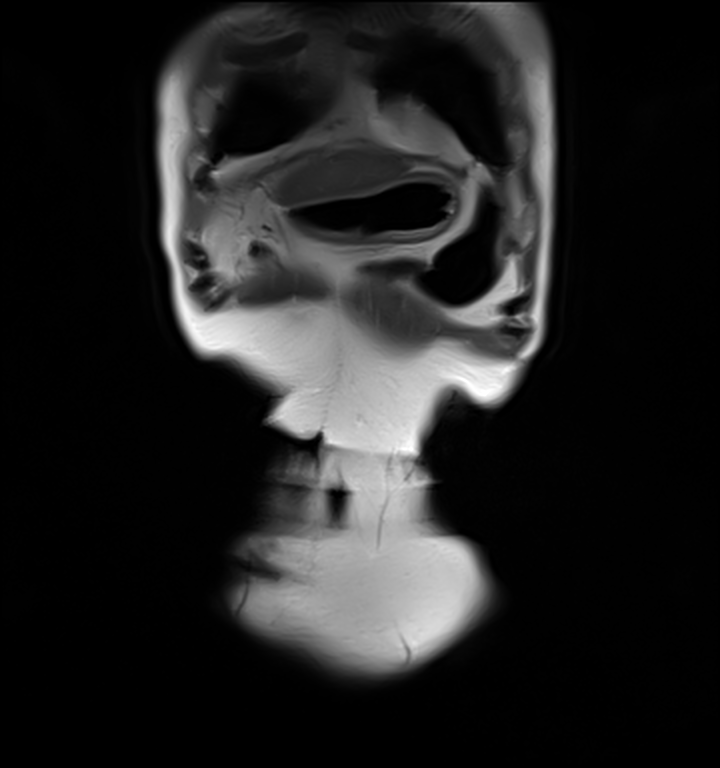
Magnetic resonance enterography at 3 T, coronal T2 HASTE.
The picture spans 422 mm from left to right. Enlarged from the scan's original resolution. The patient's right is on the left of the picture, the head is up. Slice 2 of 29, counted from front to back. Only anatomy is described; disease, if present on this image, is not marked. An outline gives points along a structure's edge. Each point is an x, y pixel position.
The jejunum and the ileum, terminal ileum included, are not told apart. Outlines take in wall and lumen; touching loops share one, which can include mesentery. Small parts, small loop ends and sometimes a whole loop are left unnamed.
Seen on this image: the stomach on both sides of the midline and the transverse colon.
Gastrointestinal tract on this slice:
- Stomach: outline 408,172 437,172 459,186 459,213 439,237 417,243 336,245 335,241 306,237 284,219 284,210 296,202 375,190
- Transverse colon: outline 482,186 491,188 507,211 501,216 501,233 495,246 501,279 481,303 446,307 424,295 409,279 380,281 356,269 366,262 381,262 392,256 419,256 427,258 429,264 444,242 468,229 476,215 478,190